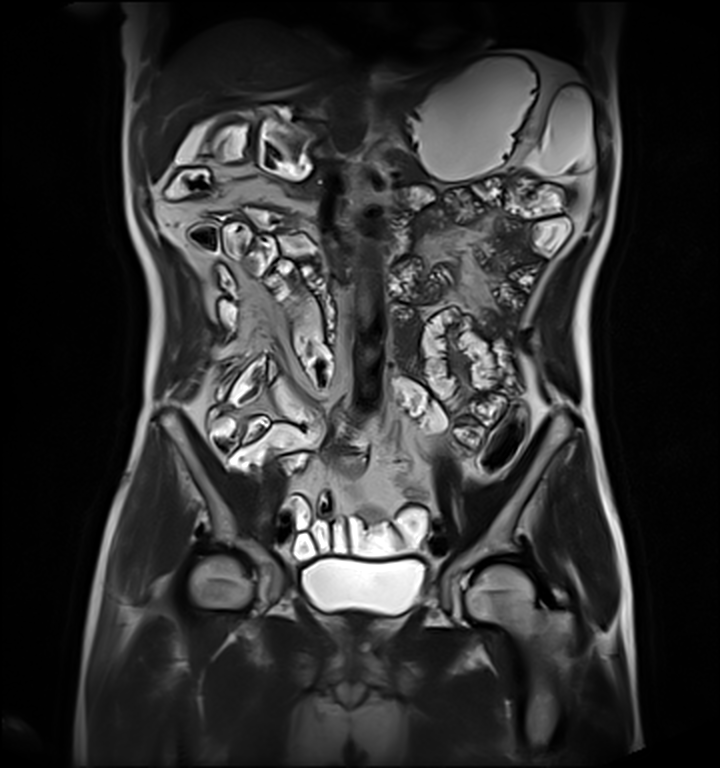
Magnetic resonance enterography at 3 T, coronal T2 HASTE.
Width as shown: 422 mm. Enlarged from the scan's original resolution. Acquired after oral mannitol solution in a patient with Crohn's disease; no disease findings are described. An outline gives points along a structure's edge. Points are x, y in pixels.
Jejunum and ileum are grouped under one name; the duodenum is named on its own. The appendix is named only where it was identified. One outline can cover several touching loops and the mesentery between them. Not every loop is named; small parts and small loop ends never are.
The stomach appears in 2 parts: outline (236, 116) (253, 122) (255, 151) (251, 161) (241, 167) (206, 163) (200, 153) (204, 130) (212, 122); outline (494, 52) (521, 54) (537, 68) (541, 80) (537, 103) (519, 134) (513, 155) (501, 169) (469, 183) (438, 183) (422, 171) (408, 147) (400, 129) (402, 118) (432, 84) (470, 60).
The duodenum lies in 3 separate regions: outline (268, 114) (281, 116) (309, 146) (315, 158) (315, 173) (305, 183) (276, 181) (254, 165) (256, 128); outline (362, 256) (373, 266) (371, 275) (363, 281) (342, 281) (338, 277) (338, 262) (342, 258) (357, 262); outline (410, 184) (429, 186) (437, 194) (437, 199) (413, 212) (411, 221) (417, 226) (417, 237) (413, 240) (411, 253) (394, 259) (386, 267) (384, 258) (388, 255) (390, 243) (390, 236) (386, 233) (388, 220) (398, 209) (400, 190).
Small intestine, 3 separate parts: outline (244, 204) (283, 208) (317, 242) (337, 312) (333, 338) (335, 375) (321, 400) (323, 409) (329, 412) (331, 427) (323, 438) (321, 451) (311, 458) (305, 471) (291, 477) (280, 473) (273, 463) (247, 473) (228, 467) (226, 458) (208, 439) (204, 425) (218, 377) (218, 364) (212, 355) (218, 331) (214, 313) (218, 290) (212, 279) (214, 256) (192, 245) (188, 232) (194, 226) (225, 222), minus the area inside outline (230, 264) (237, 264) (246, 276) (259, 280) (281, 306) (287, 320) (289, 347) (311, 391) (298, 385) (269, 351) (250, 355) (236, 345) (240, 329) (240, 284) and outline (260, 394) (267, 396) (273, 408) (273, 415) (265, 411) (256, 411) (241, 419) (234, 415) (236, 410) (241, 410) (248, 404) (255, 402) (260, 397); outline (322, 490) (333, 494) (336, 516) (357, 514) (370, 526) (391, 520) (408, 500) (423, 502) (431, 512) (431, 529) (419, 549) (397, 557) (320, 555) (300, 563) (290, 553) (294, 528) (282, 504) (288, 494) (301, 492) (315, 506); outline (510, 170) (565, 190) (573, 235) (545, 268) (521, 322) (517, 357) (525, 391) (521, 399) (512, 399) (505, 406) (503, 419) (489, 430) (479, 455) (462, 457) (452, 443) (450, 414) (444, 404) (421, 381) (409, 373) (400, 373) (392, 298) (384, 287) (384, 276) (386, 268) (406, 254) (419, 256) (428, 266) (447, 262) (457, 270) (457, 283) (445, 301) (470, 314) (489, 306) (490, 280) (476, 263) (474, 252) (488, 237) (496, 214) (486, 215) (471, 227) (454, 225) (430, 233) (418, 223) (414, 212) (438, 199) (438, 194) (426, 184) (445, 190).
The transverse colon lies in 2 separate regions: outline (188, 164) (207, 164) (213, 170) (217, 195) (205, 203) (184, 201) (181, 205) (168, 205) (162, 199) (162, 188) (178, 166); outline (566, 82) (579, 82) (591, 90) (597, 104) (595, 131) (563, 177) (534, 179) (518, 168) (542, 133) (554, 92).
Descending colon, 2 separate parts: outline (512, 400) (521, 400) (529, 408) (529, 435) (521, 445) (496, 443) (490, 437) (490, 430) (504, 419) (506, 406); outline (594, 132) (597, 132) (599, 146) (597, 165) (579, 178) (583, 184) (583, 203) (575, 211) (568, 211) (566, 190) (561, 185) (550, 185) (538, 180) (563, 178) (586, 149) (586, 144).
The sigmoid colon appears in 3 parts: outline (352, 428) (371, 444) (373, 463) (361, 479) (342, 479) (330, 469) (324, 450) (341, 442); outline (396, 374) (409, 374) (443, 404) (449, 414) (449, 425) (439, 435) (424, 435) (418, 424) (400, 407) (400, 398) (390, 387) (390, 380); outline (490, 438) (496, 444) (519, 447) (505, 467) (495, 473) (484, 473) (476, 467) (476, 458).